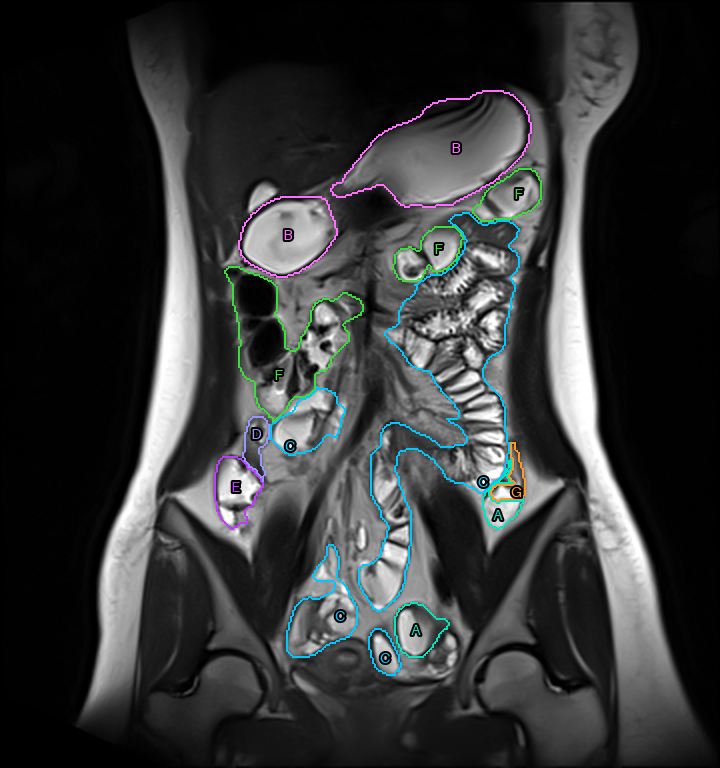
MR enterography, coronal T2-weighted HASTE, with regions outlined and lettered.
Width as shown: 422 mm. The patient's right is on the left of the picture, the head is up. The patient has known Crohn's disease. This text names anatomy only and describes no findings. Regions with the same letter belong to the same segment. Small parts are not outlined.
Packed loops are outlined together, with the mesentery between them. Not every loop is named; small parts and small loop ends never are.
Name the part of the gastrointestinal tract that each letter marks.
A: sigmoid colon
B: stomach
C: small intestine
D: ascending colon
E: cecum
F: transverse colon
G: descending colon